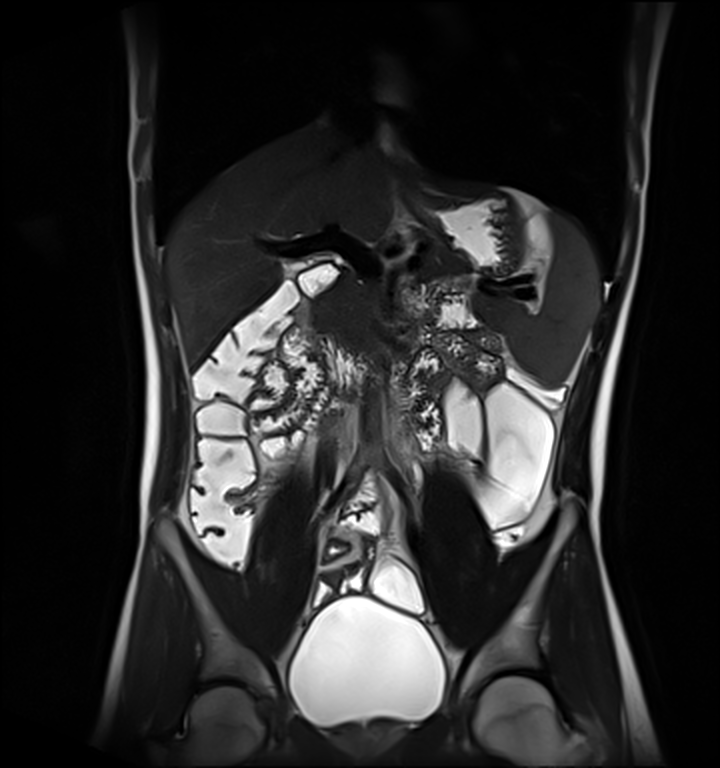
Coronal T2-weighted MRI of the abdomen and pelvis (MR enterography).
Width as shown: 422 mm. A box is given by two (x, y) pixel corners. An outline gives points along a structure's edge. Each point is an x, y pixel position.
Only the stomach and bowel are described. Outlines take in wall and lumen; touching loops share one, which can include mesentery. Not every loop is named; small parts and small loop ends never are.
This slice shows the stomach on the left side, the duodenum on both sides, the small intestine on both sides, the cecum on the right side, the ascending colon on the right side, the descending colon on the left side and the sigmoid colon.
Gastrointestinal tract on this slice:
- Stomach: box (428, 188)-(531, 279)
- Duodenum: box (294, 260)-(343, 299); outline (412, 280) (439, 284) (443, 297) (437, 306) (435, 325) (427, 345) (411, 356) (405, 391) (396, 393) (385, 381) (376, 379) (363, 395) (353, 401) (336, 397) (328, 385) (326, 366) (312, 334) (327, 334) (340, 346) (367, 354) (376, 366) (387, 366) (396, 354) (410, 349) (410, 322) (402, 313) (400, 292)
- Small intestine: outline (256, 486) (265, 486) (265, 493) (257, 500) (255, 509) (251, 503) (236, 505) (232, 501) (234, 496) (243, 496); outline (292, 322) (299, 322) (311, 334) (323, 381) (331, 390) (335, 405) (297, 453) (270, 461) (250, 437) (246, 404) (262, 368); outline (366, 474) (371, 474) (377, 482) (385, 514) (385, 531) (377, 540) (375, 559) (365, 572) (363, 583) (367, 595) (338, 597) (319, 609) (312, 609) (310, 598) (318, 574) (362, 557) (360, 540) (352, 535) (353, 549) (347, 555) (331, 563) (322, 563) (324, 544) (336, 525) (338, 510); outline (458, 274) (471, 278) (471, 307) (475, 313) (505, 336) (503, 357) (507, 367) (505, 375) (481, 395) (465, 379) (450, 379) (439, 400) (445, 416) (445, 443) (442, 441) (431, 453) (420, 453) (396, 394) (406, 391) (412, 360) (432, 337) (438, 306) (444, 297) (438, 282); outline (518, 520) (527, 520) (527, 531) (515, 545) (509, 549) (494, 545) (490, 537) (492, 530)
- Cecum: box (186, 488)-(253, 571)
- Ascending colon: outline (282, 282) (291, 284) (297, 303) (277, 347) (259, 370) (253, 393) (245, 404) (249, 439) (259, 462) (259, 481) (251, 491) (230, 495) (225, 503) (218, 503) (201, 489) (188, 487) (194, 463) (192, 414) (196, 407) (190, 374) (220, 336)
- Descending colon: outline (508, 364) (544, 386) (567, 382) (571, 393) (559, 407) (546, 409) (508, 377); box (526, 212)-(549, 247)
- Sigmoid colon: box (364, 554)-(427, 617); box (440, 378)-(551, 529)